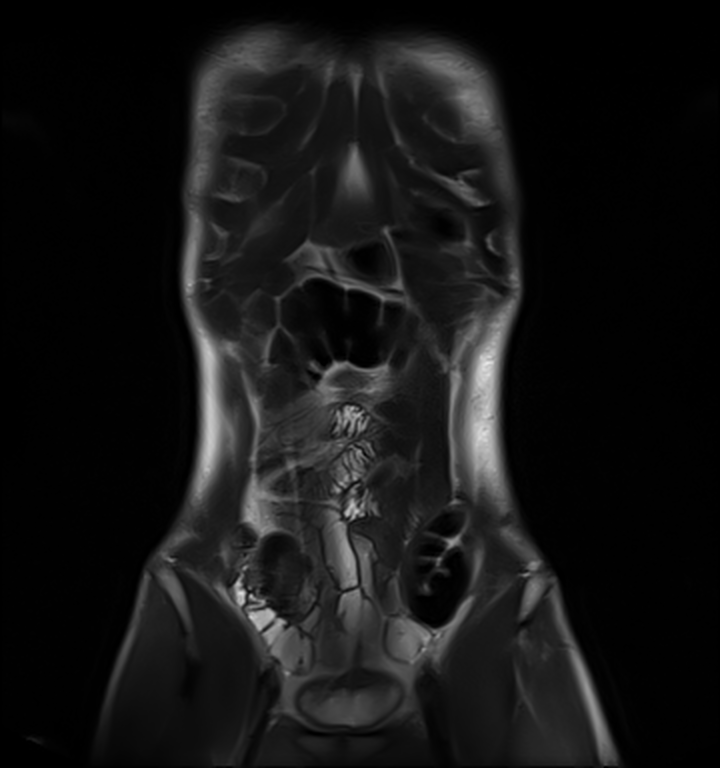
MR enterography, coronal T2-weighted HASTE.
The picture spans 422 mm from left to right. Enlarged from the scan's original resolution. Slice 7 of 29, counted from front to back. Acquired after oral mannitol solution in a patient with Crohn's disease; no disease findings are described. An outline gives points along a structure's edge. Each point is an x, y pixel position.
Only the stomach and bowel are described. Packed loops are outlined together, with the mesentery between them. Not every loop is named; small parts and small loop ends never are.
This slice shows the stomach, the small intestine on both sides of the midline, the appendix on the patient's right, the cecum on the patient's right, the transverse colon on both sides of the midline and the sigmoid colon on the patient's left.
{"stomach": "outline (372, 236) (385, 238) (391, 248) (395, 275) (389, 283) (376, 285) (358, 279) (350, 275) (338, 259) (340, 250)", "small intestine": "outline (346, 368) (367, 374) (369, 383) (359, 390) (359, 403) (385, 426) (391, 438) (391, 449) (373, 462) (365, 479) (391, 460) (395, 464) (394, 474) (399, 474) (404, 482) (410, 478) (417, 482) (417, 505) (409, 513) (419, 525) (411, 534) (409, 553) (389, 580) (387, 597) (402, 614) (427, 628) (431, 641) (415, 659) (398, 661) (386, 653) (378, 631) (364, 639) (353, 653) (343, 657) (318, 653) (309, 671) (286, 673) (244, 615) (244, 608) (265, 608) (268, 602) (254, 597) (251, 591) (244, 593) (242, 574) (258, 544) (272, 532) (293, 536) (299, 549) (311, 556) (314, 566) (322, 563) (317, 547) (310, 547) (299, 531) (280, 523) (278, 510) (292, 498) (274, 493) (272, 482) (294, 468) (323, 468) (350, 441) (330, 435) (332, 410) (338, 405) (338, 390) (332, 387) (330, 378)", "appendix": "outline (250, 592) (254, 598) (263, 598) (267, 605) (265, 607) (256, 607) (255, 609) (246, 609) (244, 606) (250, 603) (246, 596)", "cecum": "outline (236, 552) (245, 554) (245, 567) (235, 578) (241, 580) (245, 594) (243, 611) (230, 597) (230, 586) (236, 580) (228, 579) (228, 560)", "transverse colon": "outline (312, 278) (327, 280) (344, 290) (363, 290) (382, 304) (399, 304) (415, 320) (415, 339) (399, 365) (388, 359) (375, 367) (358, 367) (334, 359) (309, 393) (283, 405) (270, 405) (264, 399) (260, 378) (270, 365) (270, 350) (282, 321) (282, 302); outline (426, 214) (447, 218) (455, 226) (455, 237) (445, 246) (453, 268) (455, 337) (449, 343) (408, 291) (402, 279) (398, 248) (390, 235) (392, 226) (411, 224)", "sigmoid colon": "outline (442, 510) (457, 510) (463, 516) (461, 531) (447, 540) (447, 547) (467, 550) (473, 571) (467, 595) (453, 619) (439, 629) (430, 629) (412, 617) (402, 595) (402, 582) (416, 559) (414, 546) (418, 538)"}